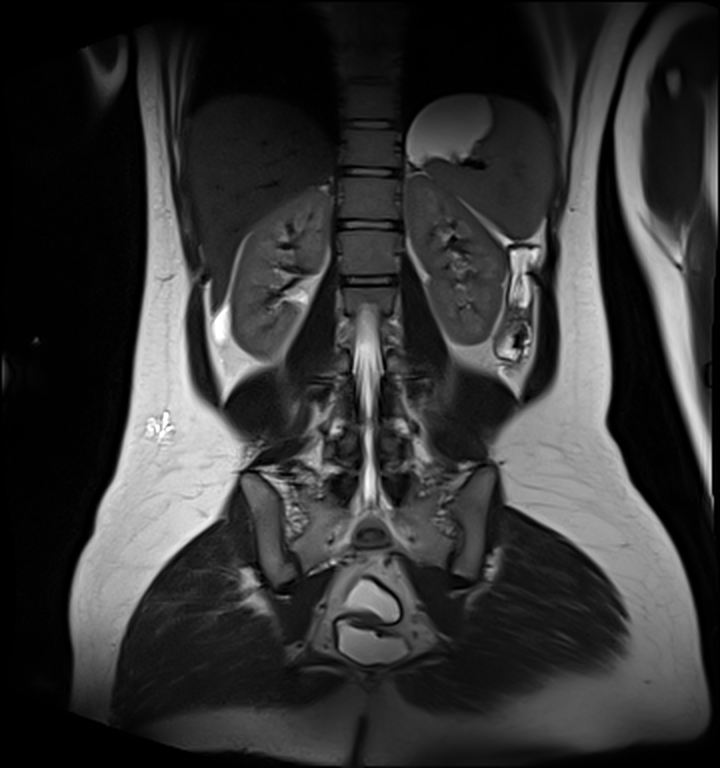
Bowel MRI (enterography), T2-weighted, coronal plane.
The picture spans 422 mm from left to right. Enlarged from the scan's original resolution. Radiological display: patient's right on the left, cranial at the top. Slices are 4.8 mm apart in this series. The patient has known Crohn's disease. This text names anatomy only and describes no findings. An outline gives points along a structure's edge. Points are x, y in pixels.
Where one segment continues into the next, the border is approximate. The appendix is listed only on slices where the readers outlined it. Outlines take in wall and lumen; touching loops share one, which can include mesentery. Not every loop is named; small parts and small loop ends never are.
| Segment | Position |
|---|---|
| stomach | outline 448,96 485,98 493,116 491,129 473,153 459,163 432,159 423,167 414,167 404,151 406,130 424,106 |
| descending colon | outline 498,234 507,236 512,242 539,246 539,257 531,270 533,305 529,355 507,373 498,371 498,360 492,351 492,340 506,311 510,277 508,254 |
| sigmoid colon | outline 362,574 375,576 387,587 382,587 367,607 346,611 342,605 344,592 348,584 |
| rectum | outline 382,588 393,590 403,604 403,619 389,629 407,640 409,653 389,665 364,667 336,651 332,622 344,612 367,608 |